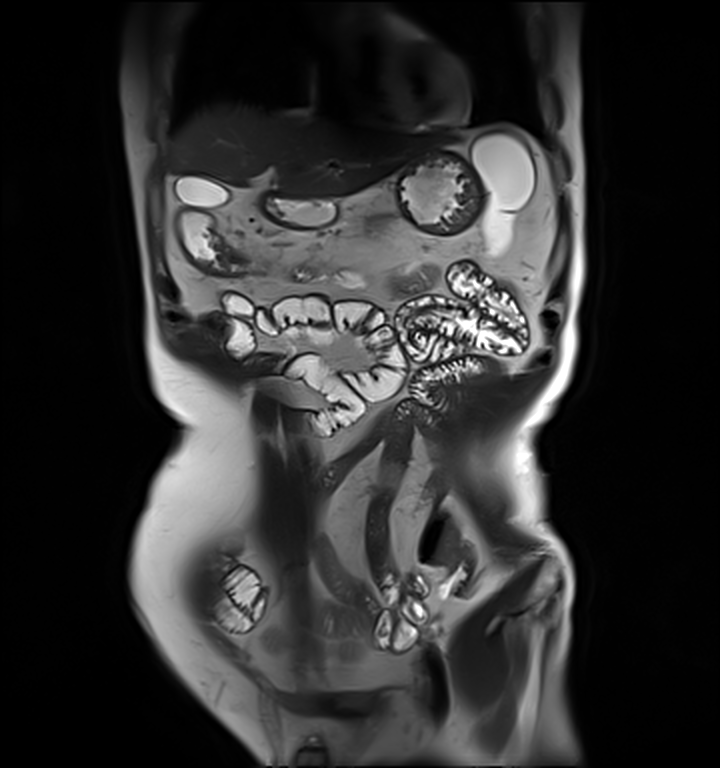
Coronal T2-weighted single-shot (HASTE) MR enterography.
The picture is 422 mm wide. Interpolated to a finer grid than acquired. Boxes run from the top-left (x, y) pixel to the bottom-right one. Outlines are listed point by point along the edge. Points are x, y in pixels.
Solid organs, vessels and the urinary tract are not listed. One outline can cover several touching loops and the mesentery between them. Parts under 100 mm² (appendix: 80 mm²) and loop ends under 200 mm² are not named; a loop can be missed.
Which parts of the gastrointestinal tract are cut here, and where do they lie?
The stomach appears in 2 parts: box (258, 190) to (339, 231); box (396, 148) to (487, 235).
Duodenum: box (388, 264) to (439, 297).
The small bowel lies in 3 separate regions: outline 464,258 477,262 498,288 511,290 529,324 531,339 527,351 523,355 476,351 480,358 497,360 499,367 489,375 462,375 461,381 442,383 451,409 433,425 411,412 411,453 397,471 384,461 386,435 375,449 351,466 328,495 320,481 322,468 365,440 386,414 393,418 394,404 408,397 408,384 404,383 391,399 370,401 359,423 342,427 333,435 318,435 311,429 284,429 262,421 250,411 254,394 300,408 327,410 334,404 320,395 321,389 312,389 301,379 288,379 273,365 234,361 224,349 230,334 200,321 200,316 222,311 220,294 224,290 243,292 266,310 282,296 317,292 325,294 332,304 336,300 371,300 383,310 385,323 391,326 394,312 406,298 441,294 457,300 446,283 446,268 454,260, minus the area inside outline 348,328 353,332 358,348 363,346 368,356 375,354 375,363 357,373 328,367 317,351 294,353 288,359 275,351 258,349 256,345 256,332 270,338 277,338 283,332 290,338 307,336 314,344 327,346 341,340 and outline 410,358 416,364 419,364 421,367 418,367 409,376 409,379 408,379 408,370 410,369 410,366 408,364 410,363; box (210, 552) to (267, 635); outline 396,488 389,502 389,547 385,569 399,578 399,595 389,615 393,622 400,609 402,588 408,585 411,572 414,576 423,576 423,581 429,584 429,595 423,601 431,610 431,619 419,628 417,639 407,651 394,655 387,647 380,653 372,641 370,620 376,614 368,609 366,598 371,596 375,602 376,592 382,588 372,579 372,568 366,555 366,516 374,500 380,496 385,498.
The transverse colon lies in 3 separate regions: outline 184,206 211,212 219,235 234,250 247,256 250,268 261,270 265,277 246,273 243,277 216,279 196,269 176,245 172,225 172,216; outline 300,264 317,268 322,274 333,274 338,268 347,268 363,276 365,287 344,289 334,285 329,279 308,279 303,283 296,283 290,272 294,266; box (468, 128) to (537, 259).
The sigmoid colon lies at box (418, 506) to (475, 601).